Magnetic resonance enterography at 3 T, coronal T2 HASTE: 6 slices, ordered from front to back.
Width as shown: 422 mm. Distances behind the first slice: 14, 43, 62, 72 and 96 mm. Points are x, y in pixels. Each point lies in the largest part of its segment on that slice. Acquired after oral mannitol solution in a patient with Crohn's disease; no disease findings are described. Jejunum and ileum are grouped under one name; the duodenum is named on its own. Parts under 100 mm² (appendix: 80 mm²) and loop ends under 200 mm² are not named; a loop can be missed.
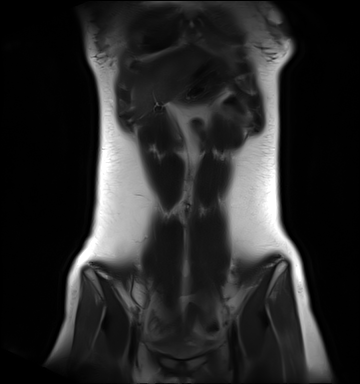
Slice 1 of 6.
Stomach (207, 83), small intestine (jejunum and ileum) (137, 295), transverse colon (231, 104).
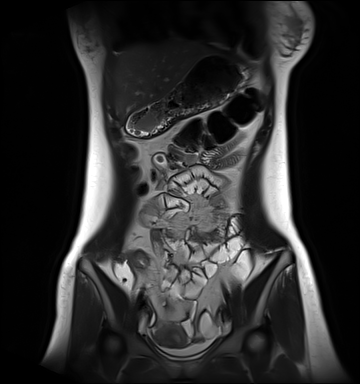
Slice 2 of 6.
Stomach (215, 79), small intestine (jejunum and ileum) (237, 247), cecum (123, 272), transverse colon (221, 126), sigmoid colon (241, 269).
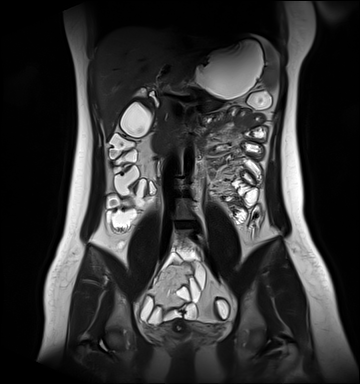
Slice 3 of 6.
Stomach (230, 71), duodenum (206, 121), small intestine (jejunum and ileum) (252, 196), ascending colon (119, 213), transverse colon (127, 182), descending colon (261, 100), sigmoid colon (221, 309).
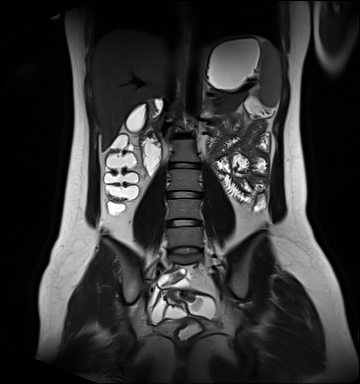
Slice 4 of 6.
Stomach (231, 64), duodenum (151, 148), small intestine (jejunum and ileum) (221, 165), ascending colon (121, 181), descending colon (254, 109), sigmoid colon (197, 304), rectum (191, 328).
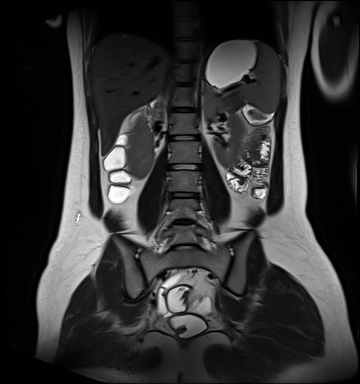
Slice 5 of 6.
Stomach (230, 61), duodenum (151, 106), small intestine (jejunum and ileum) (263, 151), ascending colon (114, 163), descending colon (254, 117), sigmoid colon (176, 299), rectum (186, 325).
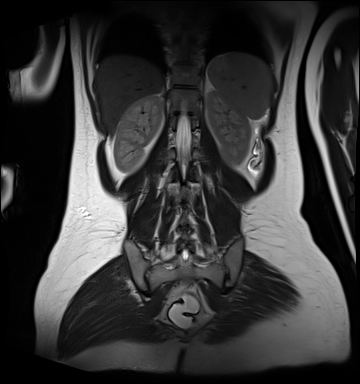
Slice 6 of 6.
Descending colon (253, 166), rectum (181, 313).
In order along the tract: stomach on slices 1, 2, 3, 4 and 5; duodenum on slices 3, 4 and 5; small intestine (jejunum and ileum) on slices 1, 2, 3, 4 and 5; cecum on slice 2; ascending colon on slices 3, 4 and 5; transverse colon on slices 1, 2 and 3; descending colon on slices 3, 4, 5 and 6; sigmoid colon on slices 2, 3, 4 and 5; rectum on slices 4, 5 and 6.